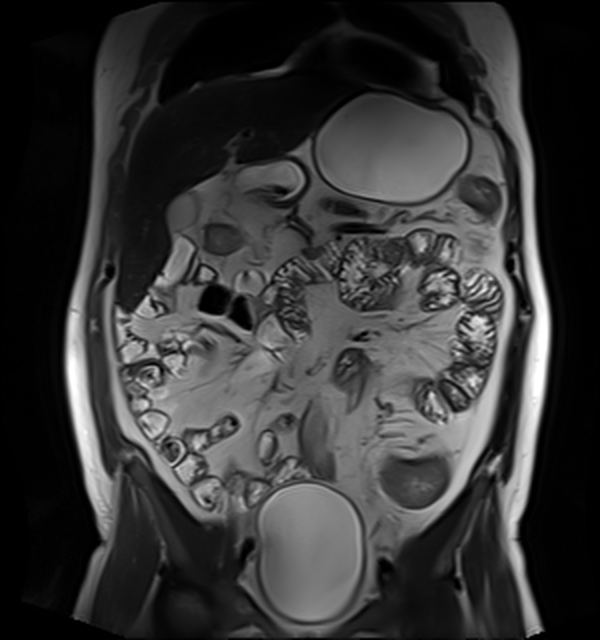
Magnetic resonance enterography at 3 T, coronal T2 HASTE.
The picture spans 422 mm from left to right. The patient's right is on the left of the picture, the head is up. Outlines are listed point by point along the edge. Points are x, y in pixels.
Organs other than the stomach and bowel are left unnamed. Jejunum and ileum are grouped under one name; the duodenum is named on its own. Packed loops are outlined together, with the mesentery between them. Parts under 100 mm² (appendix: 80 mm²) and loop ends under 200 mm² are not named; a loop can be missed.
Seen on this image: the stomach on both sides of the midline, the small intestine on both sides of the midline, the transverse colon on both sides of the midline, the descending colon to the left of the midline and the sigmoid colon.
Stomach, 2 separate parts: outline (282, 156) (299, 158) (309, 172) (309, 187) (297, 201) (287, 207) (274, 207) (257, 193) (238, 189) (236, 172) (242, 166); outline (366, 90) (389, 90) (418, 102) (437, 104) (449, 108) (465, 122) (471, 134) (469, 163) (447, 191) (433, 201) (410, 207) (358, 199) (332, 189) (318, 175) (312, 161) (312, 136) (338, 106).
The small intestine lies in 3 separate regions: outline (114, 304) (129, 312) (129, 317) (123, 320) (129, 329) (150, 342) (157, 342) (164, 332) (191, 330) (198, 324) (215, 330) (207, 332) (217, 344) (217, 357) (211, 367) (198, 377) (206, 358) (192, 351) (187, 356) (181, 377) (168, 375) (165, 378) (167, 395) (163, 399) (151, 400) (154, 408) (169, 416) (167, 433) (172, 436) (179, 436) (186, 428) (209, 428) (226, 414) (235, 414) (239, 418) (239, 429) (233, 435) (201, 452) (210, 474) (223, 478) (231, 458) (240, 472) (256, 478) (263, 476) (264, 466) (256, 455) (258, 436) (280, 414) (293, 414) (297, 425) (289, 431) (277, 432) (277, 453) (280, 456) (301, 456) (317, 479) (298, 479) (276, 485) (247, 511) (238, 509) (233, 503) (224, 505) (219, 511) (206, 511) (196, 505) (190, 490) (176, 479) (170, 464) (142, 435) (128, 409) (118, 379) (120, 362) (112, 337); outline (414, 228) (431, 228) (453, 234) (459, 240) (459, 255) (451, 267) (460, 274) (465, 274) (470, 268) (487, 270) (497, 278) (503, 292) (503, 309) (497, 322) (497, 347) (487, 383) (481, 395) (465, 411) (452, 413) (443, 425) (432, 423) (418, 413) (408, 389) (408, 380) (435, 380) (452, 363) (450, 342) (456, 337) (456, 322) (462, 304) (456, 303) (439, 311) (422, 311) (418, 293) (418, 282) (424, 271) (421, 267) (403, 272) (399, 286) (403, 297) (391, 309) (360, 313) (338, 299) (335, 281) (308, 285) (305, 305) (311, 320) (311, 333) (299, 343) (290, 343) (281, 361) (264, 357) (254, 334) (228, 317) (236, 301) (235, 291) (231, 303) (221, 315) (206, 315) (198, 307) (198, 298) (208, 286) (197, 281) (182, 281) (173, 288) (175, 309) (169, 315) (157, 321) (142, 321) (132, 313) (150, 284) (160, 275) (170, 253) (170, 244) (178, 234) (187, 236) (195, 246) (195, 253) (217, 270) (219, 279) (211, 283) (229, 286) (234, 274) (240, 270) (257, 268) (269, 276) (288, 258) (307, 254) (328, 242) (345, 246) (354, 238) (393, 238), not counting the area inside outline (378, 266) (385, 266) (387, 269) (381, 275) (372, 275) (372, 270); outline (352, 346) (361, 348) (369, 363) (377, 368) (369, 387) (359, 393) (346, 393) (332, 383) (332, 368) (338, 354).
The transverse colon appears in 2 parts: outline (208, 222) (233, 222) (243, 232) (243, 249) (223, 257) (210, 255) (202, 243) (202, 232); outline (470, 174) (485, 174) (495, 182) (491, 193) (477, 207) (466, 205) (458, 195) (460, 180).
Descending colon, 2 separate parts: outline (434, 450) (441, 450) (451, 458) (453, 481) (449, 485) (440, 485) (424, 465) (424, 458); outline (494, 184) (501, 194) (501, 207) (492, 223) (484, 221) (474, 208) (484, 203) (486, 196) (492, 193).
Sigmoid colon, 2 separate parts: outline (310, 404) (319, 412) (319, 419) (329, 434) (337, 474) (333, 483) (318, 479) (300, 453) (298, 424) (300, 416); outline (392, 454) (408, 460) (423, 458) (423, 465) (440, 486) (453, 483) (431, 505) (410, 511) (394, 503) (380, 487) (380, 466).